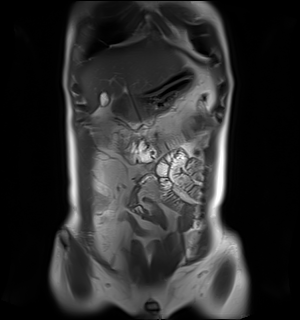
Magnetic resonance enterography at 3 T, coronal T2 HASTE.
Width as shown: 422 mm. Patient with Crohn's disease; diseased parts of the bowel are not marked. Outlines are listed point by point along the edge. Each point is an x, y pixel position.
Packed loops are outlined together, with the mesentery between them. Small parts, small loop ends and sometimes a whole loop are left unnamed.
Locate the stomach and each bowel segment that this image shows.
The slice passes through the stomach on both sides of the midline, the jejunum/ileum on both sides of the midline, the transverse colon on both sides of the midline and the sigmoid colon to the left of the midline.
Stomach: outline 184,68 189,68 193,72 191,84 174,100 166,111 151,114 150,116 143,117 136,122 128,121 121,115 113,111 112,106 114,102 119,99 120,94 126,93 131,95 136,92 149,90 156,84 169,79.
The jejunum/ileum appears in 4 parts: outline 121,212 127,212 131,214 139,227 143,229 146,232 146,234 144,236 141,236 136,233 130,223 125,221 119,216; outline 179,147 181,147 189,156 195,157 201,162 202,172 204,175 204,179 202,181 194,181 194,183 198,185 203,192 202,197 199,200 190,197 180,187 174,184 172,186 172,190 182,200 190,204 199,205 203,215 198,221 197,225 194,225 184,231 179,231 178,229 178,218 181,214 162,202 160,197 161,190 156,180 148,180 142,184 136,195 138,203 146,209 151,215 153,205 143,199 144,197 153,200 162,209 167,224 165,229 159,224 143,219 138,214 132,212 126,205 132,196 132,190 136,184 136,179 144,174 152,172 151,168 160,156 163,156 170,150 174,148 177,149; outline 132,240 137,240 140,243 140,246 133,246; outline 170,233 175,234 175,237 173,239 168,240 167,239 167,237.
The transverse colon lies in 2 separate regions: outline 183,131 187,131 189,137 185,137 183,142 178,143 176,145 177,148 174,147 170,149 165,154 160,155 153,162 138,163 135,165 128,165 122,159 121,151 118,148 115,135 116,133 120,133 124,135 144,137 147,140 151,140 155,137 155,133 157,132 159,132 161,136 166,139 178,134 182,135; outline 203,93 207,94 205,110 210,112 211,116 205,130 199,132 192,129 192,124 193,116 196,115 198,112 197,101.
Sigmoid colon: outline 194,233 197,233 197,237 195,240 195,242 193,243 192,242 192,235.